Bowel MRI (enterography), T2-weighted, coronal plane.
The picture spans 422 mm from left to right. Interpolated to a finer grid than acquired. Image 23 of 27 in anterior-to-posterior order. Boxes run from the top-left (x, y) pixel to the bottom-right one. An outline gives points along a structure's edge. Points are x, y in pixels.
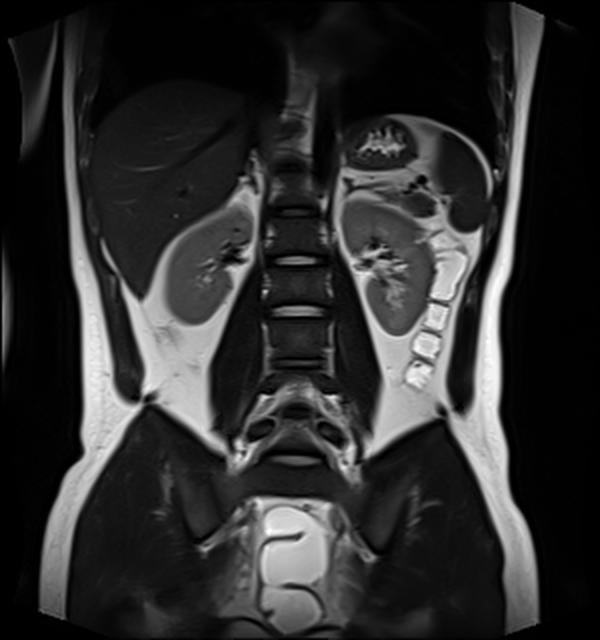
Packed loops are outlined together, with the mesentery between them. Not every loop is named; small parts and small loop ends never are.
Seen on this image: the stomach to the left of the midline, the descending colon to the left of the midline, the sigmoid colon and the rectum.
Bowel segments:
- Stomach: box (346, 118) to (417, 169)
- Descending colon: outline 436,226 447,230 465,246 469,265 451,302 451,315 443,332 443,349 437,358 435,371 423,389 408,389 402,385 402,372 412,355 410,338 420,325 428,299 426,292 434,271 434,254 428,236
- Sigmoid colon: box (262, 504) to (325, 539)
- Rectum: box (256, 530) to (331, 637)